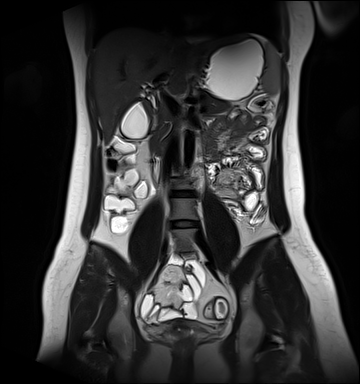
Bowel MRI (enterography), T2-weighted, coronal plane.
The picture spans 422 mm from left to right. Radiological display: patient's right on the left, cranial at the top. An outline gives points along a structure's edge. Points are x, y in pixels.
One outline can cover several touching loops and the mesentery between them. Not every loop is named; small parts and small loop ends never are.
Stomach, 2 separate parts: outline 135,100 146,101 152,111 150,131 143,139 126,138 119,129 119,122 123,112; outline 250,36 258,39 264,49 265,65 259,79 259,84 251,94 238,101 226,101 214,97 201,86 201,67 207,61 210,54 219,47.
The duodenum appears in 3 parts: outline 150,90 153,90 156,93 159,101 159,108 154,113 153,113 151,105 143,99; outline 152,152 157,153 162,158 160,181 157,186 154,184 151,177 149,159; outline 207,115 215,115 216,119 209,131 206,144 203,145 200,139 202,130 201,118.
The small intestine appears in 2 parts: outline 172,254 178,255 184,259 192,258 197,260 205,271 205,283 199,297 195,301 197,317 195,319 176,318 162,323 148,324 139,315 140,303 148,291 154,294 154,301 162,306 171,305 178,308 182,303 179,285 185,279 185,276 180,266 168,263 168,259; outline 236,105 248,111 252,115 264,116 266,118 266,125 270,131 268,141 264,145 267,156 261,163 264,172 264,188 260,193 259,198 263,205 259,201 253,211 241,219 238,219 222,200 222,197 231,197 232,192 227,188 214,189 210,183 205,172 203,158 203,150 208,142 210,131 217,116 225,114, excluding the area inside outline 225,132 227,133 226,143 222,146 220,146 217,138 219,135, outline 243,138 245,138 246,139 246,142 240,148 240,151 235,151 234,150 233,150 239,144 239,143 241,141 241,140 and outline 226,168 238,170 240,172 229,182 219,182 217,180 218,175.
The ascending colon occupies outline 108,148 112,148 120,154 119,158 116,160 116,172 113,176 113,183 119,191 128,193 136,204 135,210 128,218 126,231 119,234 111,232 108,220 103,211 103,198 110,175 106,169 106,150.
Transverse colon: outline 114,135 118,135 135,144 136,160 133,166 137,170 140,179 147,180 153,187 153,194 149,194 142,199 136,198 131,191 123,192 114,183 114,176 117,173 117,160 121,156 119,151 109,147.
The descending colon appears in 2 parts: outline 259,92 264,92 273,102 273,106 265,112 251,112 246,108 246,103 248,99; outline 259,202 265,208 264,219 259,225 255,227 254,230 252,230 252,227 249,224 249,219.
Sigmoid colon: outline 215,296 222,296 228,301 229,313 223,320 207,319 203,316 204,306.